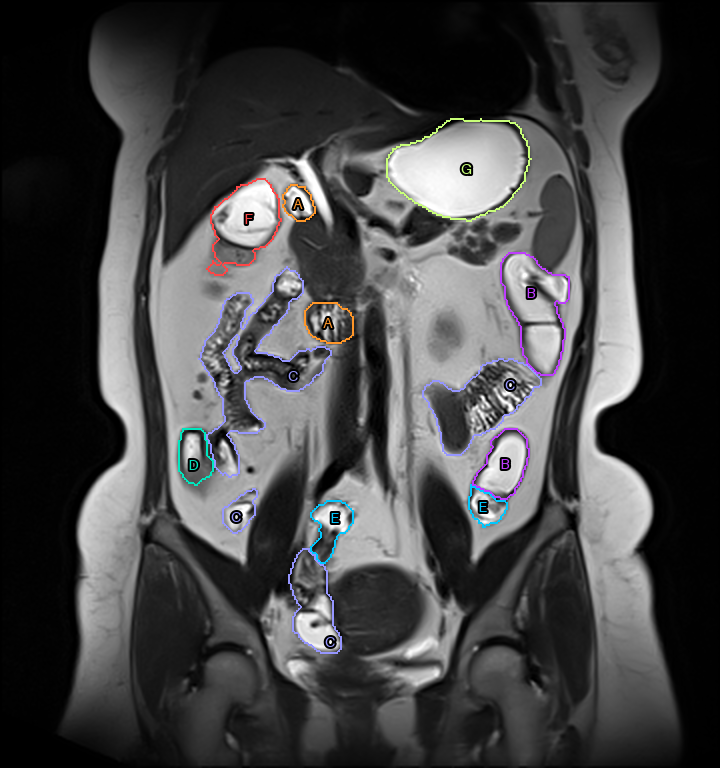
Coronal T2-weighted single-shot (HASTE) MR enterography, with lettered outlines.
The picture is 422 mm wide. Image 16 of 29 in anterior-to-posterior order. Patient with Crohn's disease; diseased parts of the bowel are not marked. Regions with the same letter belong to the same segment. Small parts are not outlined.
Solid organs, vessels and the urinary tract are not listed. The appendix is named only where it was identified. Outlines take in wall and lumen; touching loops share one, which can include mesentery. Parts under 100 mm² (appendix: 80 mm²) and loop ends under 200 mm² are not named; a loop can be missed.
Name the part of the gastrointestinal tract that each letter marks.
A: duodenum
B: descending colon
C: small bowel
D: cecum
E: sigmoid colon
F: ascending colon
G: stomach